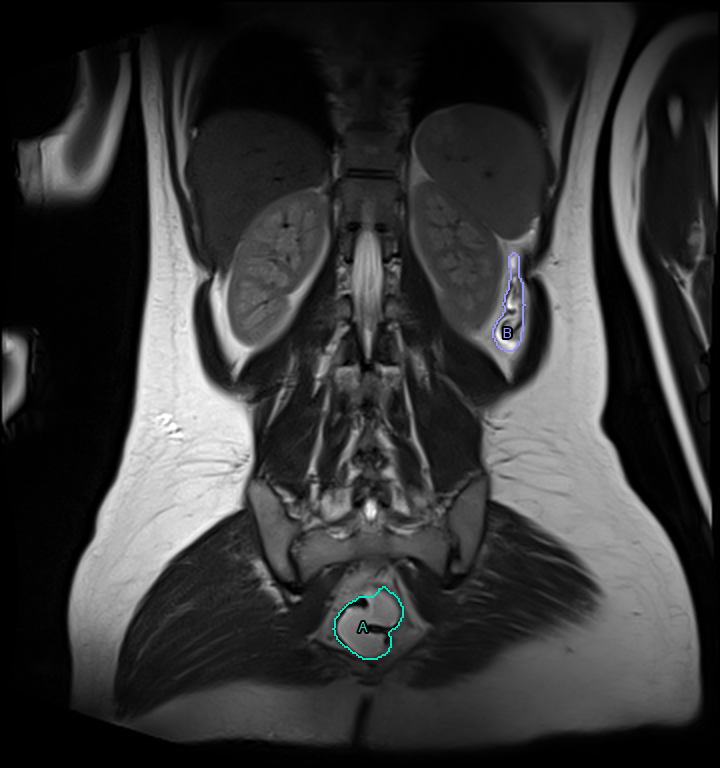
MR enterography, coronal T2-weighted HASTE, with regions outlined and lettered.
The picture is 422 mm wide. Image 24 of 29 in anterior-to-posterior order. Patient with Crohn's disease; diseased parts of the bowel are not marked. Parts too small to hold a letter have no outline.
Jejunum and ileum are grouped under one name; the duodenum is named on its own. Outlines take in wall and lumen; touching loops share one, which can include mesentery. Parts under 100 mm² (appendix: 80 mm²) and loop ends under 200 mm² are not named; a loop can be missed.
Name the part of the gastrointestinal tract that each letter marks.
A: rectum
B: descending colon